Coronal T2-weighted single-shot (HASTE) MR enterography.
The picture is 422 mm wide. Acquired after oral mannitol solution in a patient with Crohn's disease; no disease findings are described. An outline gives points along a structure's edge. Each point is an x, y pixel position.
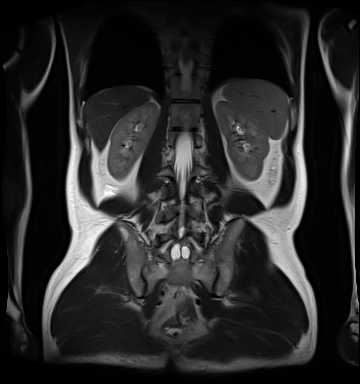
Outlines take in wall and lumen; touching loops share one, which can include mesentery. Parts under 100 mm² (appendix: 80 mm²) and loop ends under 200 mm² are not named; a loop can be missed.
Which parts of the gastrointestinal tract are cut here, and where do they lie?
The slice passes through the rectum.
The rectum occupies outline (186, 297) (191, 299) (196, 318) (187, 322) (183, 331) (178, 336) (171, 337) (162, 331) (161, 327) (167, 319) (176, 313) (177, 305) (182, 302).